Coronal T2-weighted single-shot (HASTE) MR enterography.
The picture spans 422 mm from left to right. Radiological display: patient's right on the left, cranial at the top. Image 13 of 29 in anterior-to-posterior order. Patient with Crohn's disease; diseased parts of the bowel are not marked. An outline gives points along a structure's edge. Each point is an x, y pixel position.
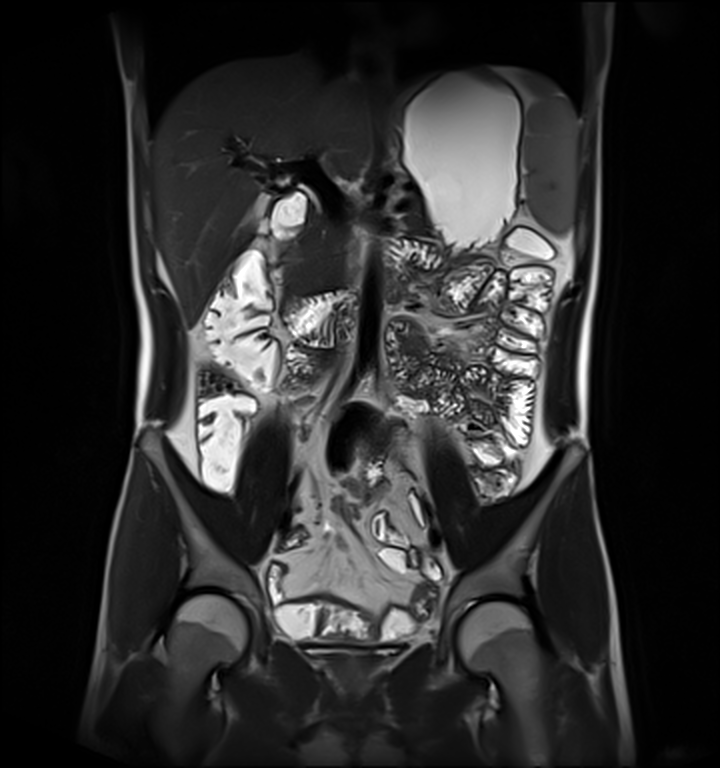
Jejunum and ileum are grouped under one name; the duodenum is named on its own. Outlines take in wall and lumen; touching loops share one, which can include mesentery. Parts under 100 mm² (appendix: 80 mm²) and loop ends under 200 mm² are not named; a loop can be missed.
The slice passes through the stomach on the patient's left, the duodenum on both sides of the midline, the jejunum/ileum on both sides of the midline, the cecum on the patient's right, the ascending colon on the patient's right, the transverse colon on both sides of the midline and the sigmoid colon.
Stomach: outline 450,68 471,68 503,78 517,90 525,114 515,217 499,241 467,253 450,253 432,235 418,190 398,161 398,122 404,104 430,78.
Duodenum, 3 separate parts: outline 294,186 305,190 313,205 295,239 276,241 266,227 266,206; outline 332,288 349,288 359,294 355,329 347,345 312,351 288,335 280,323 280,304 290,296; outline 392,234 405,234 417,240 413,263 403,277 390,275 382,265 380,244.
The jejunum/ileum appears in 4 parts: outline 378,510 385,510 391,523 414,546 435,556 443,566 443,581 431,615 413,635 391,645 362,647 347,641 290,639 276,625 274,608 266,593 266,568 272,560 287,564 287,575 281,580 286,600 331,594 367,610 374,618 388,604 405,606 410,601 422,576 413,569 396,573 378,559 380,544 370,531 370,520; outline 294,524 301,524 309,532 309,537 295,549 276,551 278,538; outline 292,340 317,352 325,364 325,371 311,397 301,401 288,401 278,391 284,348; outline 418,240 439,242 450,254 487,254 502,270 515,268 528,258 537,258 553,270 553,303 543,324 539,375 533,390 531,441 529,447 516,447 502,428 494,425 493,429 519,451 515,457 489,469 474,471 474,458 464,436 447,419 433,413 413,419 390,415 398,384 388,373 384,351 388,322 394,316 407,316 421,326 432,344 441,344 457,354 464,344 478,339 490,312 502,303 501,299 492,303 485,313 458,315 452,311 438,295 442,274 412,269, minus the area inside outline 466,386 469,386 471,388 471,391 476,396 479,396 481,399 478,399 477,397 474,397 473,395 470,395 468,393 468,390 466,389.
Cecum: outline 222,458 239,458 233,489 229,493 212,491 198,475 200,460 217,462.
The ascending colon lies at outline 210,362 237,376 257,396 259,409 237,457 202,461 198,459 194,439 194,388 200,366.
The transverse colon appears in 2 parts: outline 248,246 265,254 267,275 275,290 271,333 283,346 281,375 275,387 261,395 214,363 202,325 210,298 226,279 236,256; outline 518,224 535,228 555,246 557,253 553,261 528,257 515,267 502,269 496,248 504,232.
The sigmoid colon lies in 3 separate regions: outline 350,402 367,404 393,416 394,422 403,420 411,430 408,433 406,427 398,433 387,450 381,475 389,480 389,485 369,505 362,505 346,487 350,474 362,481 361,457 356,457 349,471 339,477 326,467 326,436 338,412; outline 408,486 411,486 417,492 419,501 425,510 427,527 423,531 416,527 414,514 404,493; outline 508,460 519,462 521,477 517,487 501,499 480,499 472,476.